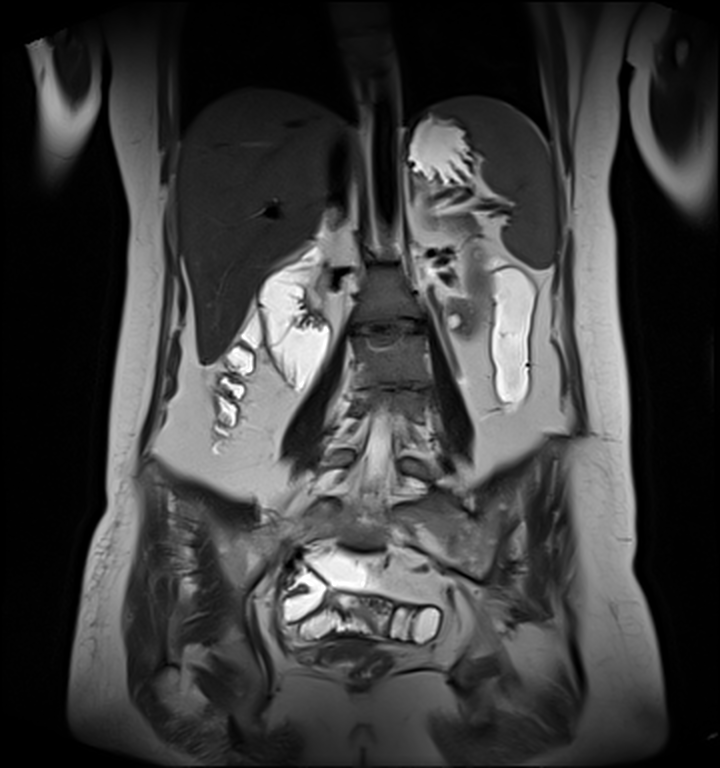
MR enterography, coronal T2-weighted HASTE.
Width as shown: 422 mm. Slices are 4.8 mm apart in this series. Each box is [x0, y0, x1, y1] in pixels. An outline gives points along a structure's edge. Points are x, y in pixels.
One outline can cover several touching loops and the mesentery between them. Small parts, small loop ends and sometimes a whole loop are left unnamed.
The slice passes through the stomach on the patient's left, the duodenum, the small intestine (jejunum and ileum), the ascending colon on the patient's right, the descending colon on the patient's left, the sigmoid colon and the rectum.
The stomach lies at box [404, 114, 477, 189].
Duodenum: box [256, 242, 333, 389].
The small intestine (jejunum and ileum) lies at box [280, 550, 373, 641].
The ascending colon lies at outline 252,312 257,314 261,330 261,345 255,350 255,371 245,378 247,393 239,402 239,421 223,442 221,451 214,455 210,451 214,441 214,408 210,397 212,374 218,367 220,356.
The descending colon lies at box [486, 256, 539, 409].
The sigmoid colon occupies box [328, 592, 443, 645].
The rectum lies at box [350, 652, 393, 681].